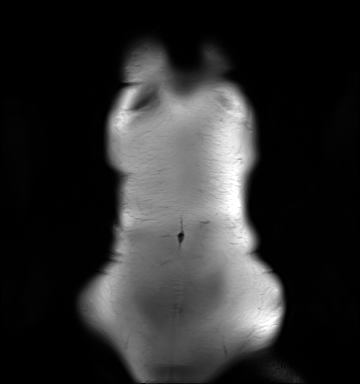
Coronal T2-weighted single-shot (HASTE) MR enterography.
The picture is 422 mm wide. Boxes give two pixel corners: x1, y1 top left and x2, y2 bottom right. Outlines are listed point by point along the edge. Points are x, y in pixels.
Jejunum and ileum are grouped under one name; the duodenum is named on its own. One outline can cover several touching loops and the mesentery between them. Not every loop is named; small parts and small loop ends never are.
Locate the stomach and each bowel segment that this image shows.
This image shows no part of the stomach, small intestine, colon or rectum.